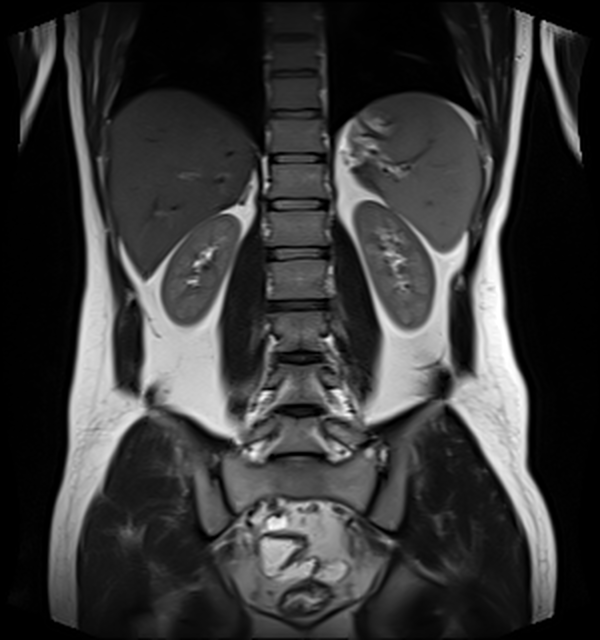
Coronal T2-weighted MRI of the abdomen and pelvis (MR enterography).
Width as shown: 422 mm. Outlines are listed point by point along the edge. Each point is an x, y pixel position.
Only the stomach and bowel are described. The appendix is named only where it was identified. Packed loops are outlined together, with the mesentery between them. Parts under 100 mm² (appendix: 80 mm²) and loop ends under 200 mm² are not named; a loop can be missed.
Seen on this image: the stomach to the left of the midline, the small bowel, the sigmoid colon on both sides of the midline and the rectum.
Stomach: outline 368,108 383,114 391,126 381,142 381,151 375,157 362,157 357,151 340,151 338,136 342,126.
The small bowel occupies outline 278,510 287,512 289,516 287,527 281,531 264,533 262,529 264,518.
The sigmoid colon occupies outline 288,532 303,534 307,538 306,556 317,556 322,564 343,560 349,566 349,573 339,581 328,581 316,575 315,579 301,583 297,579 266,577 260,571 256,540 262,534.
Rectum: outline 308,580 319,580 327,584 333,592 333,599 315,615 288,617 280,613 276,609 278,598 290,586.